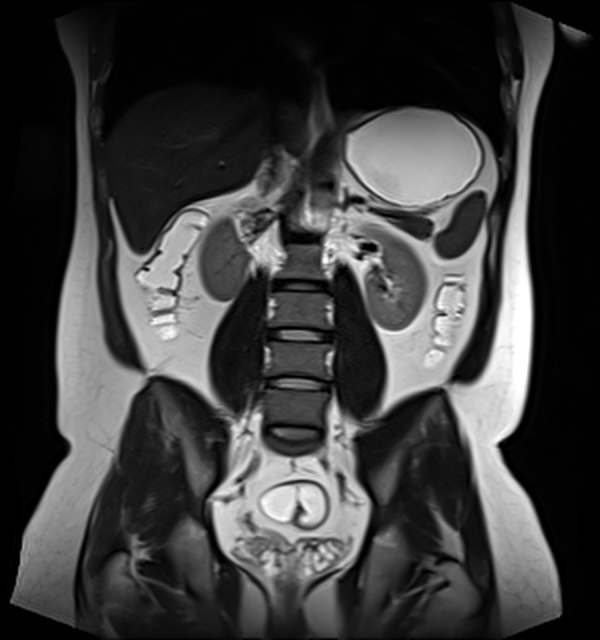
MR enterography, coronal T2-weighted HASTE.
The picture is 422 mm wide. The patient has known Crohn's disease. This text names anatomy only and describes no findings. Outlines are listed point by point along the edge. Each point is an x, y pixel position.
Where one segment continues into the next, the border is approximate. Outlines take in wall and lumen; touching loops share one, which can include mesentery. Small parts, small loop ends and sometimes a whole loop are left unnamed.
The stomach is seen at outline 400,106 443,108 475,130 483,146 483,167 467,189 437,203 400,207 382,201 356,181 344,163 346,132 384,110.
The duodenum lies at outline 246,198 251,198 257,204 257,209 243,225 238,225 234,221 236,210 238,204.
The ascending colon lies at outline 174,218 178,226 193,224 201,231 181,270 183,281 175,308 177,335 171,341 164,341 148,323 146,296 134,274 152,255 160,234.
Transverse colon: outline 186,208 205,210 209,214 209,223 203,229 193,223 178,225 176,216.
The descending colon lies at outline 446,274 461,274 465,278 465,309 453,330 453,343 445,359 430,369 424,365 424,354 432,345 436,290.
The sigmoid colon lies at outline 292,480 313,480 325,488 325,491 301,506 291,518 293,525 270,519 262,513 258,505 260,494 270,486.
The rectum lies in 2 separate regions: outline 288,570 297,578 297,595 291,603 286,603 276,591 276,576 280,572 285,574; outline 322,492 329,494 329,515 325,521 313,529 294,525 292,518 302,506.